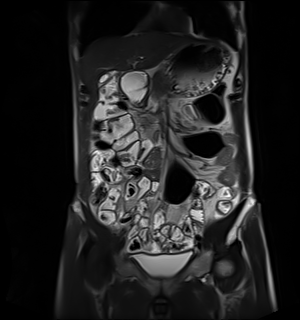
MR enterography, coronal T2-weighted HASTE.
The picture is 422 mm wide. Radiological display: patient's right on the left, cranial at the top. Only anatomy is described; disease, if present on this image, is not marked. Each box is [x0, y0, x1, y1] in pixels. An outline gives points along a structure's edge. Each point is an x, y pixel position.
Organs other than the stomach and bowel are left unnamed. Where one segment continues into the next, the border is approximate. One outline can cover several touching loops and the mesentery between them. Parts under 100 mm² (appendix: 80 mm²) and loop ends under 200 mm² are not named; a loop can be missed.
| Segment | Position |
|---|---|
| stomach | box [119, 70, 158, 112]; box [161, 41, 231, 97] |
| small bowel | outline 154,143 154,146 160,150 160,164 158,168 159,187 154,196 147,203 151,218 160,205 165,204 166,221 176,224 180,218 186,214 191,205 189,195 194,187 195,181 197,179 205,181 204,185 206,192 203,198 201,199 202,208 204,211 203,226 196,235 196,237 193,239 193,245 178,253 168,253 165,251 156,253 128,251 125,245 128,241 127,234 129,227 116,227 102,223 97,217 97,205 88,201 88,197 92,192 89,162 91,153 95,149 109,150 111,148 115,151 118,162 122,167 138,166 144,168 143,161 154,147, minus the area inside outline 124,182 125,182 125,183 124,184 124,188 122,190 123,191 123,198 121,196 121,194 122,193 122,186 121,185 121,184 122,184, outline 109,185 114,185 115,186 114,187 113,186 112,186 111,187 110,187 109,186 and outline 133,197 136,199 136,204 132,206 126,212 125,202; outline 224,132 232,133 237,137 236,142 229,142 227,144 233,148 231,158 238,164 238,173 234,177 235,183 233,187 235,195 231,199 221,196 221,191 219,188 221,184 218,181 219,175 228,166 217,165 215,163 215,160 218,157 218,155 223,148 227,145 223,142 |
| ascending colon | outline 94,133 98,133 99,138 106,143 108,143 111,147 109,149 97,149 94,146 92,140 92,135; outline 95,121 99,122 101,121 102,122 102,124 100,127 101,129 99,129 97,131 93,130 93,125; outline 117,102 124,102 127,105 127,110 124,111 120,108 116,104 |
| transverse colon | outline 114,72 119,74 117,80 119,96 122,99 125,99 128,105 128,112 132,116 135,129 138,131 140,136 139,138 143,140 146,138 153,142 153,147 142,161 144,167 138,165 122,166 119,162 116,151 112,148 112,146 101,139 98,132 94,132 101,130 103,124 101,120 94,121 94,112 99,102 99,89 109,80, minus the area inside outline 117,102 124,102 127,105 127,110 124,111 120,108 116,104; outline 220,81 226,84 226,89 223,96 225,106 225,116 223,120 216,125 210,125 202,120 189,120 182,111 183,106 187,103 190,103 198,96 206,94 214,89 |
| sigmoid colon | box [164, 160, 194, 204]; box [180, 131, 224, 158]; outline 198,179 203,179 209,182 211,185 216,189 215,193 210,197 205,199 204,196 208,192 207,188 205,185 206,181; box [212, 198, 232, 219] |